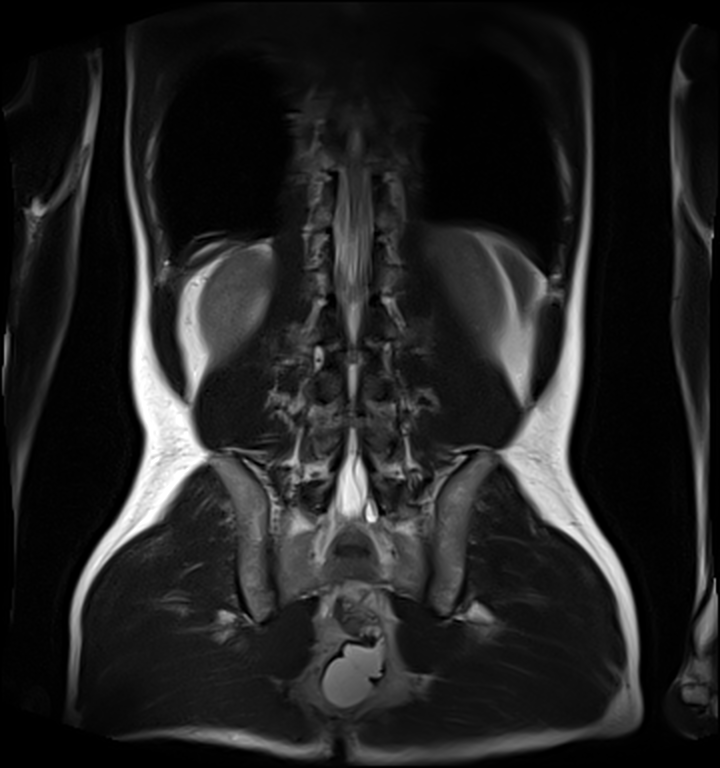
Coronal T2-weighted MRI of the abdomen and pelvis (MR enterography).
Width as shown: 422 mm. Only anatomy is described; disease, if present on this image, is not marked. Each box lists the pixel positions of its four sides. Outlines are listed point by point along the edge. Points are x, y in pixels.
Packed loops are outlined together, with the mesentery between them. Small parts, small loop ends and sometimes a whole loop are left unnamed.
This slice shows the small intestine, the sigmoid colon and the rectum.
{"small intestine": "outline (336, 596) (345, 596) (350, 602) (363, 604) (366, 608) (375, 610) (375, 615) (379, 617) (358, 615) (355, 629) (340, 629) (340, 624) (336, 623) (334, 617)", "sigmoid colon": "box left=354, top=620, right=387, bottom=643", "rectum": "box left=318, top=640, right=387, bottom=711"}